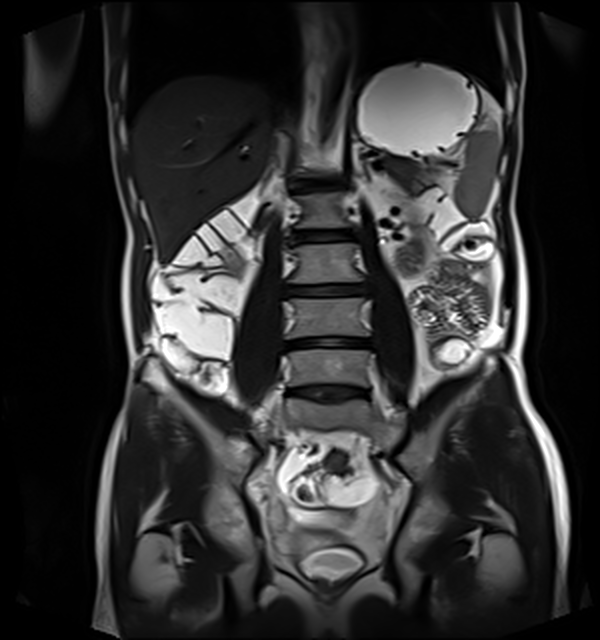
Coronal T2-weighted single-shot (HASTE) MR enterography.
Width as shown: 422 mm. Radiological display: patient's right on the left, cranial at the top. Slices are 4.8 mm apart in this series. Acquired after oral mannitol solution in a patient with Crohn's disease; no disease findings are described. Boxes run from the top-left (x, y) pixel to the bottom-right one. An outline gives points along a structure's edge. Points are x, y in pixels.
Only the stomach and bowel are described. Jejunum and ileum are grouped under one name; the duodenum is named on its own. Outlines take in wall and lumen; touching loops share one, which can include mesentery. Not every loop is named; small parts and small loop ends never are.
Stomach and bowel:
- Stomach: box (352, 60) to (481, 159)
- Small intestine: box (190, 360) to (231, 397); box (274, 440) to (381, 509); box (394, 238) to (491, 341)
- Cecum: outline 212,310 227,310 237,320 231,359 227,363 219,359 202,359 191,373 174,371 160,355 160,340 202,312
- Ascending colon: outline 258,182 263,184 263,189 251,230 255,255 243,268 243,277 239,280 247,290 241,315 234,315 227,309 206,307 197,317 162,337 154,327 150,305 152,274 165,270 184,242 202,224 241,198
- Descending colon: outline 434,184 441,186 470,220 485,218 493,226 495,253 487,263 470,261 442,247 426,227 416,207 416,198; box (428, 334) to (475, 371)
- Sigmoid colon: outline 332,450 343,450 349,456 349,465 355,471 344,473 341,477 328,471 322,458
- Rectum: box (288, 526) to (367, 587)